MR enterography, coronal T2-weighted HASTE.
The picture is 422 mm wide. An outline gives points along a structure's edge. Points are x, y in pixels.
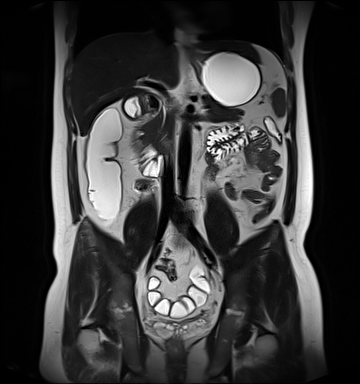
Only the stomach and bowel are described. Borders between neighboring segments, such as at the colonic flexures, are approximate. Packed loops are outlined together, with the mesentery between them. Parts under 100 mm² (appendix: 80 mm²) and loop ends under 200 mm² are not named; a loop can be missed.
{"stomach": "outline 138,91 143,91 142,101 147,111 136,119 130,119 122,110 122,102 125,98; outline 218,51 239,53 258,65 261,71 262,83 257,94 248,102 234,107 223,106 216,102 198,81 197,73 200,62 210,54", "duodenum": "outline 145,91 157,93 162,102 161,112 155,117 150,117 141,126 145,131 145,141 151,144 158,152 166,155 164,172 161,177 145,177 141,174 138,169 138,156 132,147 133,132 141,127 138,125 138,121 148,111 143,101", "small intestine": "outline 140,179 155,180 158,181 158,184 149,194 139,193 134,189 134,183; outline 197,266 203,270 204,277 209,281 210,287 209,296 202,305 197,306 195,311 180,318 170,318 150,309 146,296 146,284 149,278 158,277 160,285 156,290 160,292 164,298 173,301 180,296 187,295 187,288 192,284 189,273 192,268; outline 234,122 243,124 246,130 253,126 262,129 271,143 271,147 279,154 276,163 281,167 282,172 277,181 270,186 268,191 261,187 262,179 266,173 261,171 256,166 248,165 241,149 237,152 229,153 219,160 216,163 218,170 212,178 206,174 205,140 208,129; outline 226,182 230,182 233,185 232,194 235,200 230,199 225,194 223,187; outline 244,189 254,189 258,193 263,192 266,195 265,201 260,205 254,205 250,202 246,202 242,198 242,191", "ascending colon": "outline 110,106 116,107 119,110 123,129 115,158 121,167 122,201 115,222 107,225 101,221 87,197 84,147 93,121 102,111", "descending colon": "outline 271,198 274,199 274,206 271,212 268,214 265,210 262,210 262,208; outline 265,116 270,116 273,119 281,134 280,144 266,130 263,123 263,118", "sigmoid colon": "outline 167,247 170,248 170,254 167,257 173,260 175,264 177,278 174,281 170,281 163,271 155,267 160,262 160,257 165,252 164,249; outline 261,211 263,212 265,211 266,216 264,218 260,219 256,223 253,223 252,222 253,216 257,213 259,213", "rectum": "outline 167,338 182,339 184,348 178,352 168,352 164,347 164,342"}